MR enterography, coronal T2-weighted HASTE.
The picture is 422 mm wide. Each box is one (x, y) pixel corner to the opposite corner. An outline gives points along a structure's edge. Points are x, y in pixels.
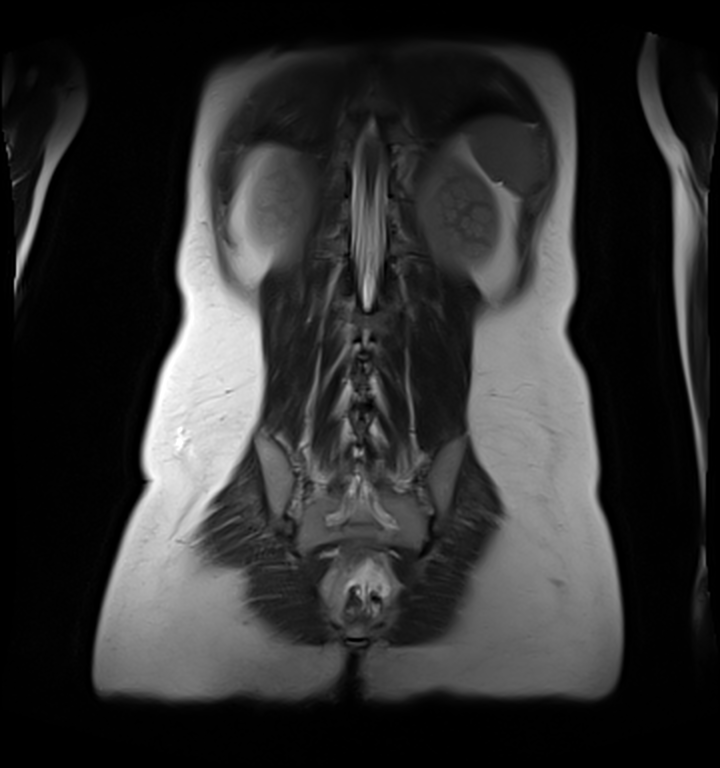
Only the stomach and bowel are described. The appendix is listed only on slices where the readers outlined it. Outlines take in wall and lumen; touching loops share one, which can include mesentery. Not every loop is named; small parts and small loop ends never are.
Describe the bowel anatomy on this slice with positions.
The rectum lies at box (342, 558) to (395, 619).